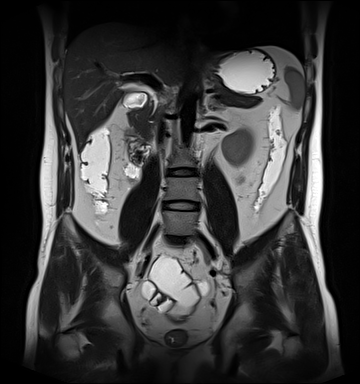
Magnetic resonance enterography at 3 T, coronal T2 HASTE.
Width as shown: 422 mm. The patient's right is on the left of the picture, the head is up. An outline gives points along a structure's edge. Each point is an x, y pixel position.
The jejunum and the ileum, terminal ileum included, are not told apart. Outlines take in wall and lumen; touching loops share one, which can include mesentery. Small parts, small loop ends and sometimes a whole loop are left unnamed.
Bowel segments:
- Stomach: outline 249,48 261,49 272,58 276,68 275,77 272,83 261,92 254,94 236,93 221,83 220,79 214,73 215,65 223,56 234,51
- Duodenum: outline 128,91 144,91 149,95 149,99 145,102 142,108 126,108 121,101 124,94; outline 128,129 133,130 145,142 151,145 150,154 142,167 132,163 128,158 125,140 125,133
- Small intestine: outline 130,162 140,168 140,174 136,179 129,179 123,172 124,167; outline 147,279 154,285 160,293 172,301 170,311 162,313 159,312 142,296 140,287 143,281; outline 200,280 206,280 210,284 210,290 205,296 201,295 196,283
- Ascending colon: outline 102,125 109,129 111,162 107,175 108,190 105,197 108,202 108,208 100,217 104,222 103,225 99,226 94,222 97,216 91,196 86,191 84,183 79,176 79,152 87,135 96,127
- Descending colon: outline 276,105 280,106 281,109 282,128 288,143 287,153 280,176 256,217 253,213 252,204 256,197 257,188 270,147 267,134 269,111
- Sigmoid colon: outline 161,253 176,257 182,267 192,278 192,281 181,285 168,296 161,292 147,277 152,262
- Rectum: outline 172,329 183,329 187,332 188,338 183,345 171,347 165,342 164,335; outline 190,282 193,282 196,286 200,300 194,311 184,321 175,323 167,317 168,314 172,313 171,309 173,305 173,301 169,296 175,290